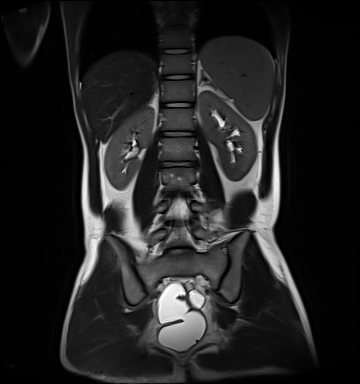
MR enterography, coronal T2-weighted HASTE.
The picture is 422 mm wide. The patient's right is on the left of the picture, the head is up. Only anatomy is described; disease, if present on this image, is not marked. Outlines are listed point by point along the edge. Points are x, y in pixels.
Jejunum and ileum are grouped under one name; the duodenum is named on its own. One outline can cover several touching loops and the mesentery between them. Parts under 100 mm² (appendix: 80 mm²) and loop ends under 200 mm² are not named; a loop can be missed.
This slice shows the sigmoid colon and the rectum.
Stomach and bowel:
- Sigmoid colon: outline (185, 287) (188, 291) (196, 289) (204, 295) (205, 303) (203, 307) (200, 309) (195, 308) (192, 307) (185, 299) (176, 299) (182, 293)
- Rectum: outline (174, 281) (184, 285) (183, 290) (175, 299) (185, 300) (192, 308) (200, 310) (207, 322) (207, 329) (202, 339) (188, 351) (181, 353) (161, 346) (156, 340) (157, 330) (161, 325) (157, 320) (156, 314) (157, 299) (163, 289)